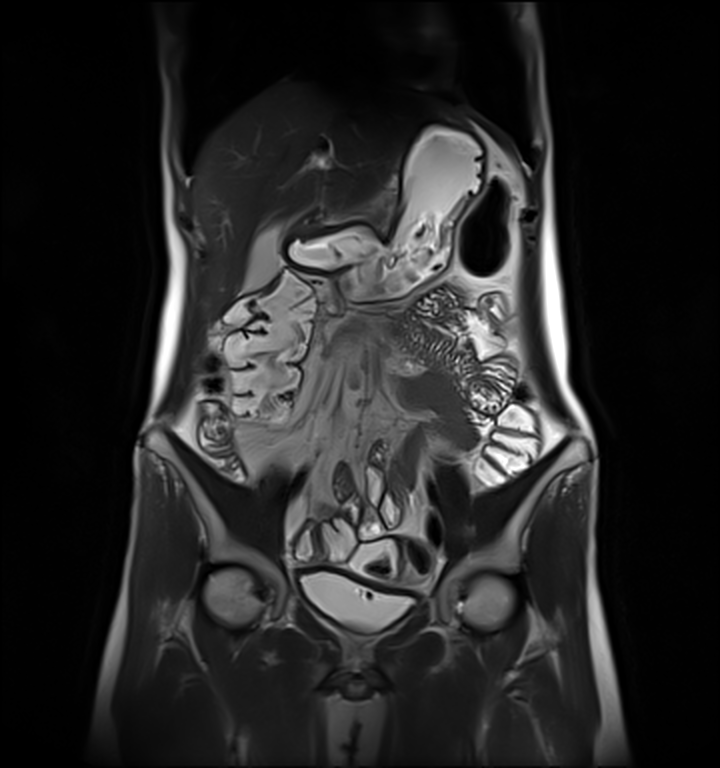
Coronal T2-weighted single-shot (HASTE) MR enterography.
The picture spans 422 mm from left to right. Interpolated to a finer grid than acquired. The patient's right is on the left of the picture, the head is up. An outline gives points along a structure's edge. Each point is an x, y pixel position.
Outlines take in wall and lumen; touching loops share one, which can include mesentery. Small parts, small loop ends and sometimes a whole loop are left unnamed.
This slice shows the stomach on both sides of the midline, the small intestine on both sides of the midline, the ascending colon on the patient's right, the transverse colon on both sides of the midline, the descending colon on the patient's left and the sigmoid colon.
Bowel segments:
- Stomach: outline 428,122 469,128 487,148 485,183 457,220 451,263 437,279 403,299 358,305 344,297 333,277 300,271 280,255 286,232 298,220 307,222 308,214 317,214 324,224 363,222 376,236 385,238 398,213 402,156 418,130
- Small intestine: outline 206,398 217,398 231,406 235,451 247,468 247,481 243,485 230,483 198,447 198,406 200,400; outline 444,282 465,294 469,337 477,357 485,360 506,352 515,356 519,370 515,397 497,408 493,429 475,449 464,451 444,439 439,431 427,432 419,450 415,491 405,506 401,525 371,541 358,543 347,558 347,567 353,573 339,565 296,561 288,545 290,514 299,516 307,510 312,516 323,516 314,511 314,506 336,507 332,493 336,464 345,462 351,468 361,492 368,452 376,440 387,442 389,466 404,438 418,424 438,417 433,409 412,411 396,401 388,376 421,378 428,374 418,373 408,363 408,354 386,333 382,318 384,314 403,312 416,298
- Ascending colon: outline 220,318 225,322 221,351 229,368 229,377 221,393 210,395 202,389 206,375 204,360 210,351 212,326
- Transverse colon: outline 284,266 313,280 321,302 309,353 301,364 303,381 295,394 293,411 285,421 264,423 254,419 253,423 242,425 234,419 230,405 234,392 222,351 228,331 222,316 242,294 263,288; outline 492,178 505,182 511,196 507,214 509,255 495,275 474,277 460,263 458,228 462,214 480,199; outline 492,290 501,292 507,302 507,317 499,324 505,351 495,357 478,357 466,308 477,308 476,300
- Descending colon: outline 518,384 529,388 527,405 535,410 541,424 541,451 529,469 497,487 484,487 472,475 474,462 496,425 498,408 516,397
- Sigmoid colon: outline 386,534 417,538 431,550 435,565 425,583 408,587 372,581 348,567 348,558 358,544